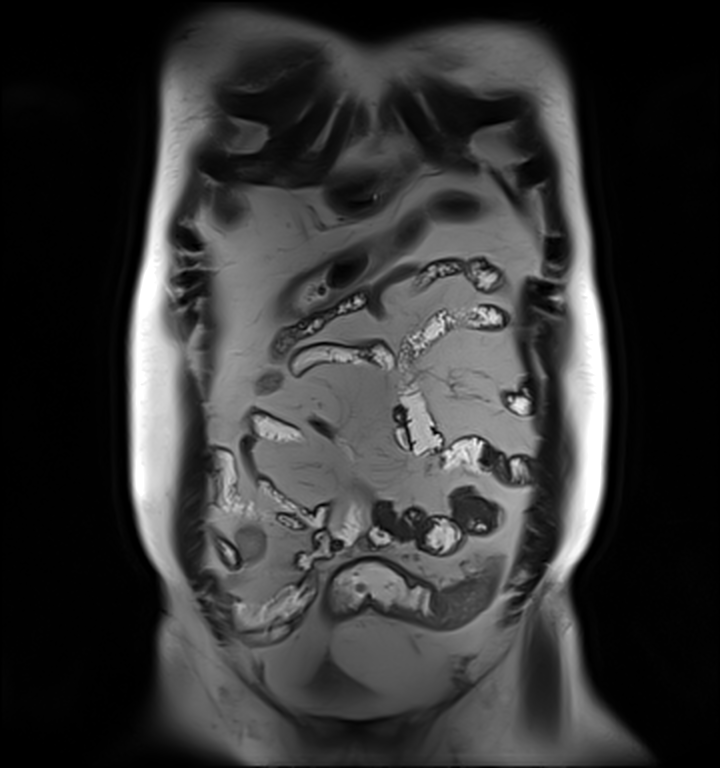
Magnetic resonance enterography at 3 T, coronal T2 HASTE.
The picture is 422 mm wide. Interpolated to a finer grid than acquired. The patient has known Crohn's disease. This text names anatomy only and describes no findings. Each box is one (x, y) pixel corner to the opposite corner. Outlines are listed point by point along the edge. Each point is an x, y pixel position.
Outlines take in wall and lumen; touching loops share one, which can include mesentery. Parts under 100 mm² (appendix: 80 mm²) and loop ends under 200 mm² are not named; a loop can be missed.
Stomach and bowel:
- Stomach: box (324, 162) to (413, 219)
- Small bowel: outline 252,406 295,424 303,432 303,439 297,443 258,439 251,450 255,469 271,478 288,498 302,506 333,502 332,524 340,521 346,504 354,497 352,486 356,482 367,486 374,498 389,500 396,512 403,512 408,506 419,506 432,516 447,516 450,513 448,494 458,486 469,484 484,498 497,502 505,512 505,519 491,535 468,535 465,543 451,555 428,555 411,541 406,541 392,543 377,551 362,551 354,547 320,563 317,566 319,593 301,623 279,643 252,647 242,641 232,625 232,600 239,598 250,604 259,604 271,598 282,586 300,577 292,560 298,552 312,545 307,529 288,529 280,525 267,509 262,509 255,523 265,534 263,555 235,571 218,559 214,538 218,534 231,538 248,520 224,513 214,503 208,450 210,446 225,446 233,452 239,470 239,491 244,496 253,496 254,482 244,467 238,447 244,433 242,418; outline 446,256 483,256 505,274 509,285 499,293 482,293 474,289 463,275 452,275 434,281 421,291 414,291 414,278 404,275 381,296 381,317 372,315 367,309 342,313 315,333 300,339 295,347 324,340 359,344 379,338 397,352 402,340 438,310 455,312 472,304 501,306 511,316 507,327 499,331 478,331 458,325 411,362 409,375 425,396 446,444 466,434 479,434 504,454 531,456 533,479 527,485 502,485 487,471 446,471 433,455 412,455 402,449 394,441 392,419 392,410 406,377 399,371 386,371 371,363 322,363 294,377 288,371 285,359 274,361 270,357 270,344 282,328 307,322 312,316 341,304 362,288 373,290 398,266 423,266; outline 312,416 327,422 335,430 335,437 330,439 318,433 308,421; box (500, 374) to (535, 417)
- Transverse colon: box (212, 192) to (245, 225); outline 444,190 477,196 485,211 477,219 463,223 430,221 415,247 373,277 350,285 339,297 322,303 301,319 282,321 276,317 278,296 292,278 336,252 393,228 408,212 423,208 432,196
- Sigmoid colon: box (320, 556) to (501, 631)